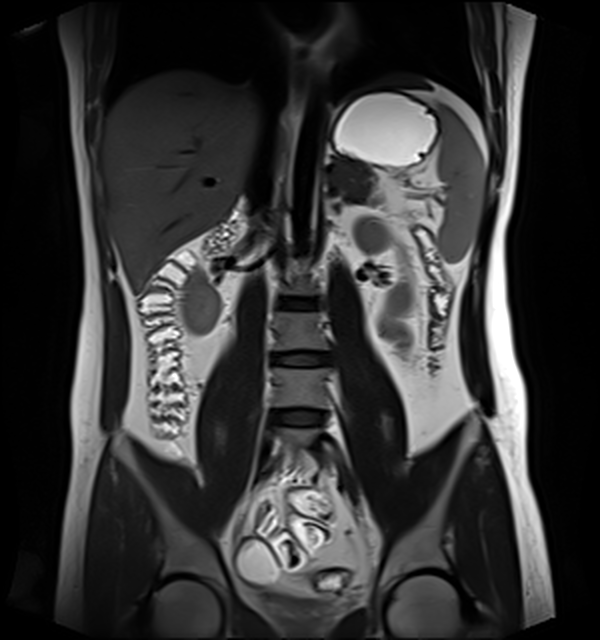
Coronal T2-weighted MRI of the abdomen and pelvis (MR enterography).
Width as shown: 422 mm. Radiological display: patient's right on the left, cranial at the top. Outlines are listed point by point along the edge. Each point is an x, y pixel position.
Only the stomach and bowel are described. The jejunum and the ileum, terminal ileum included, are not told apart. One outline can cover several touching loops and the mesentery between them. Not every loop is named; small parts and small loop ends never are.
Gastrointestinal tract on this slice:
- Stomach: outline 372,90 407,92 435,110 441,133 431,153 421,163 386,171 342,157 332,149 330,130 338,112 356,96
- Duodenum: outline 240,200 243,202 245,225 237,236 233,251 219,261 206,265 200,257 204,236
- Small intestine: outline 296,464 315,472 317,487 329,496 333,504 333,521 329,524 331,537 301,571 282,571 279,579 269,585 248,583 240,579 234,569 236,548 242,538 245,540 246,536 254,535 254,518 260,502 269,500 284,521 286,486 278,478 284,468; outline 392,326 405,326 413,334 411,349 405,355 400,355 394,342 384,335 384,330
- Ascending colon: outline 184,248 197,256 197,267 187,276 183,287 175,292 173,313 181,330 181,375 189,400 189,417 179,435 160,439 150,429 146,403 148,354 144,328 136,313 136,300 146,291 148,282 166,258
- Descending colon: outline 412,224 423,224 433,232 439,259 455,284 455,297 443,340 445,347 441,351 428,349 430,278 426,275 418,246 408,231
- Sigmoid colon: outline 328,566 345,566 353,570 351,583 341,593 318,593 308,581 308,576 314,570